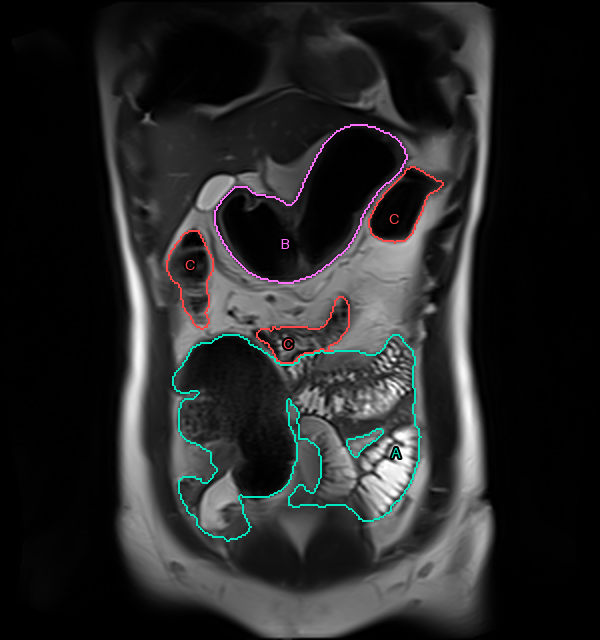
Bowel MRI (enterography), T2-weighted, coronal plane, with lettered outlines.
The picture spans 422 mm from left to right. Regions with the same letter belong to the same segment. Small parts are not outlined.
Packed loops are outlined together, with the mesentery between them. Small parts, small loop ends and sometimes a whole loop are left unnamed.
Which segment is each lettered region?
A: small bowel
B: stomach
C: transverse colon